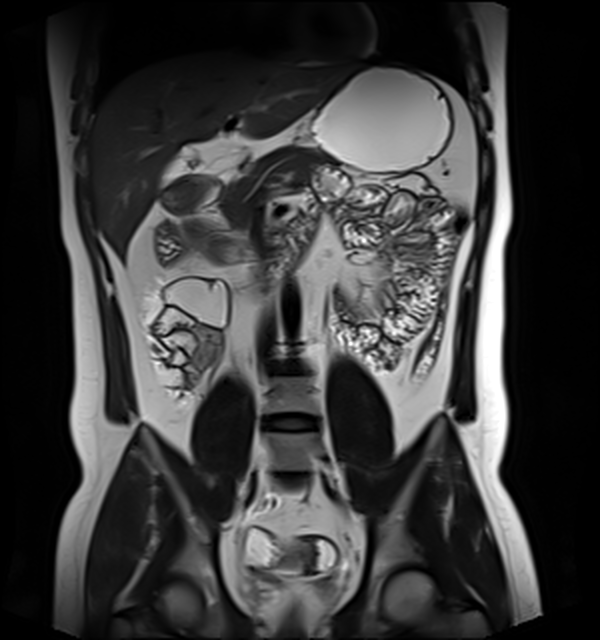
MR enterography, coronal T2-weighted HASTE.
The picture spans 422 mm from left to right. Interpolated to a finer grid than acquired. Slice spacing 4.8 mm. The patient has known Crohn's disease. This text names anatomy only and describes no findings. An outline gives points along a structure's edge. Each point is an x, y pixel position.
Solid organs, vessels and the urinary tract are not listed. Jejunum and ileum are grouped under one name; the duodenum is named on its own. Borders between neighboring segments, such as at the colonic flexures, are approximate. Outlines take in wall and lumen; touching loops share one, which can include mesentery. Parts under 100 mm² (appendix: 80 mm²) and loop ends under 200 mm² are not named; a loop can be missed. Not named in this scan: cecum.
The slice passes through the stomach on both sides of the midline, the duodenum, the jejunum/ileum on both sides of the midline, the ascending colon to the right of the midline, the transverse colon to the left of the midline, the descending colon to the left of the midline and the sigmoid colon on both sides of the midline.
Stomach, 2 separate parts: outline (182, 176) (207, 177) (203, 191) (195, 198) (195, 211) (174, 215) (160, 203) (160, 192); outline (374, 64) (393, 64) (415, 70) (439, 84) (449, 98) (453, 110) (453, 135) (445, 151) (429, 165) (397, 175) (364, 173) (336, 163) (314, 145) (310, 120) (316, 110) (352, 74).
The duodenum lies in 3 separate regions: outline (164, 220) (177, 226) (179, 235) (187, 246) (187, 253) (171, 269) (160, 267) (152, 253) (154, 230); outline (210, 174) (217, 174) (223, 180) (223, 191) (213, 205) (196, 211) (196, 198) (204, 191) (206, 178); outline (308, 184) (315, 190) (317, 199) (323, 202) (317, 235) (301, 263) (288, 269) (277, 283) (264, 287) (260, 285) (258, 278) (266, 264) (278, 255) (280, 248) (286, 243) (282, 234) (286, 231) (290, 214) (300, 209) (300, 192).
Jejunum/ileum, 2 separate parts: outline (154, 274) (163, 280) (164, 306) (177, 308) (202, 328) (214, 332) (221, 332) (227, 326) (223, 330) (223, 345) (215, 350) (205, 371) (191, 386) (191, 395) (181, 403) (174, 401) (156, 381) (146, 357) (146, 336) (138, 329) (138, 320) (144, 315) (142, 300) (152, 291) (150, 278); outline (318, 166) (339, 168) (351, 176) (354, 184) (395, 186) (414, 196) (441, 194) (453, 208) (451, 225) (461, 241) (449, 276) (447, 309) (403, 346) (401, 359) (393, 371) (370, 371) (359, 355) (342, 349) (328, 329) (326, 318) (334, 311) (336, 290) (359, 314) (360, 322) (377, 324) (384, 311) (384, 284) (392, 272) (388, 260) (377, 249) (346, 249) (342, 245) (338, 226) (330, 219) (324, 202) (318, 199) (310, 183) (310, 172).
The ascending colon occupies outline (180, 276) (219, 278) (231, 286) (231, 319) (221, 331) (200, 325) (177, 307) (164, 305) (164, 284) (167, 286).
The transverse colon occupies outline (404, 172) (425, 172) (441, 193) (414, 195) (401, 187) (382, 183) (384, 178).
The descending colon lies in 2 separate regions: outline (442, 312) (445, 314) (445, 325) (435, 365) (427, 377) (416, 381) (410, 377) (416, 352) (434, 320); outline (456, 208) (465, 208) (469, 214) (469, 227) (461, 237) (452, 225).
Sigmoid colon: outline (248, 526) (267, 528) (275, 534) (280, 546) (289, 546) (296, 534) (321, 532) (337, 544) (339, 561) (335, 567) (307, 577) (302, 577) (297, 569) (250, 567) (240, 559) (240, 548).